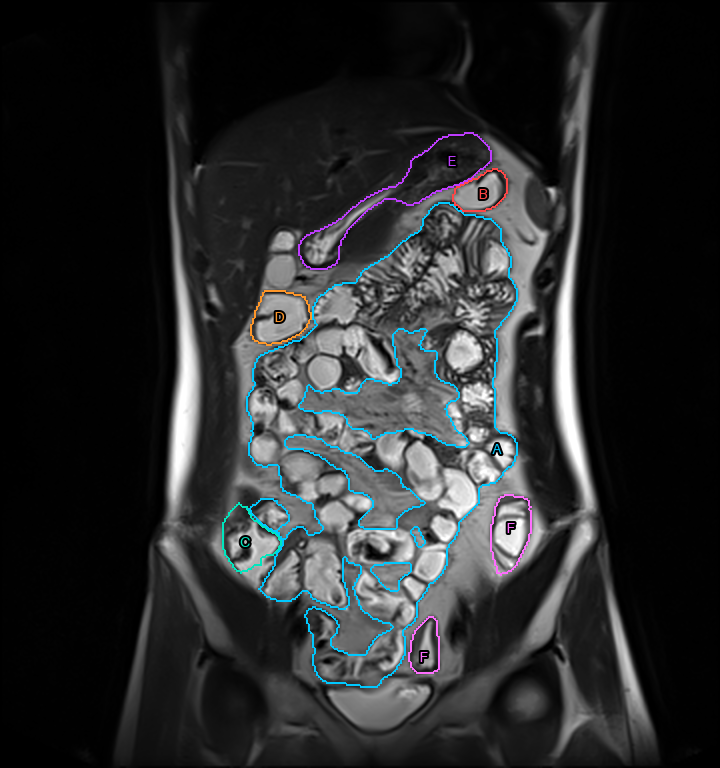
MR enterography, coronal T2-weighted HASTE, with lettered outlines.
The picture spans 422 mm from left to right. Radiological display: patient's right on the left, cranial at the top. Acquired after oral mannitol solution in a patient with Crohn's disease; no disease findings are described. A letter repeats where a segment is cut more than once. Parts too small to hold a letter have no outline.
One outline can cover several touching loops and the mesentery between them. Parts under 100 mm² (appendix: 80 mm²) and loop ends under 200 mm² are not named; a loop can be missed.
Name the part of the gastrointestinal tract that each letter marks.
A: jejunum/ileum
B: transverse colon
C: cecum
D: ascending colon
E: stomach
F: sigmoid colon